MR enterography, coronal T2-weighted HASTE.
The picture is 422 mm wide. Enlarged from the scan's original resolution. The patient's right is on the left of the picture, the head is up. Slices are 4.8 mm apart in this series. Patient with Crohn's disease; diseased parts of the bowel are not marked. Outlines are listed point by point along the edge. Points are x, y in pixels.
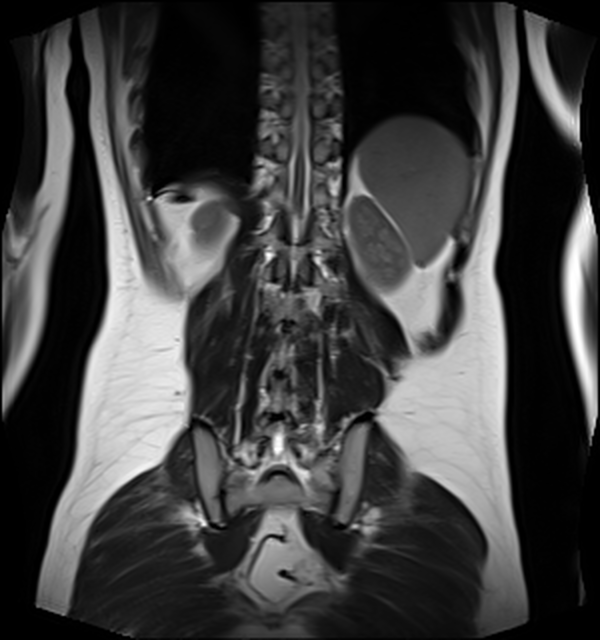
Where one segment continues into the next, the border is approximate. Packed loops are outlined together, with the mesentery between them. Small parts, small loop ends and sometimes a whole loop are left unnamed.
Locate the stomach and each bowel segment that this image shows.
Rectum: outline 282,532 301,550 301,561 293,572 299,583 287,599 268,603 250,589 246,574 260,540 268,534.